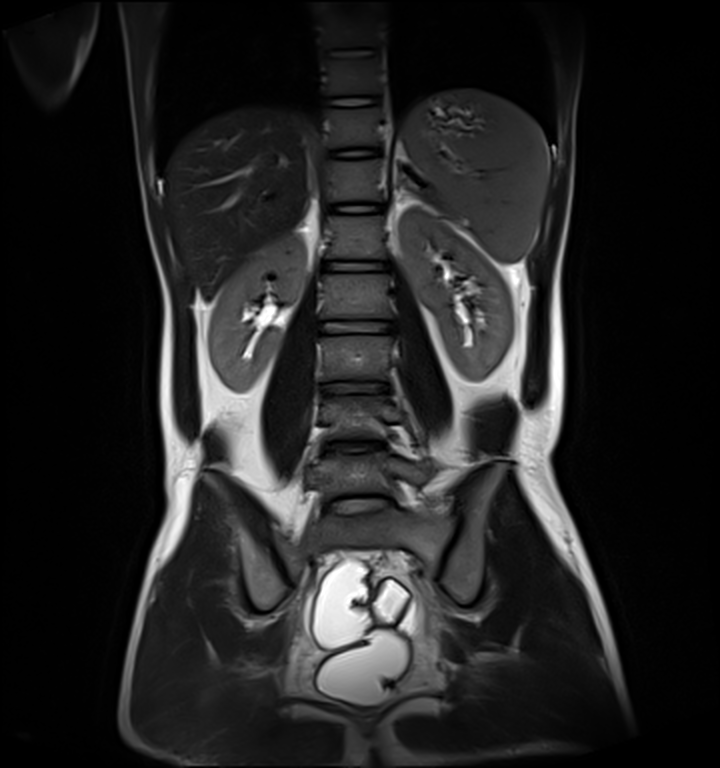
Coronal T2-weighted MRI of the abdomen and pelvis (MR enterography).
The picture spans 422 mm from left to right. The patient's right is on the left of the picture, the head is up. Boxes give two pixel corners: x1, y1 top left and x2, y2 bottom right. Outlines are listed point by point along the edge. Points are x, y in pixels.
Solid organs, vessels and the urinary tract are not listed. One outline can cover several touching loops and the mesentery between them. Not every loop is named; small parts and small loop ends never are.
This slice shows the stomach to the left of the midline, the sigmoid colon and the rectum.
The stomach occupies box x1=424 y1=84 x2=491 y2=135.
The sigmoid colon lies at outline 372,570 374,582 393,576 409,588 419,608 419,625 413,633 406,635 395,625 378,623 365,607 352,609 354,598 366,595 364,580.
The rectum is seen at box x1=310 y1=558 x2=413 y2=709.